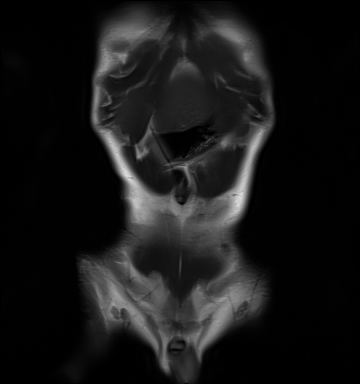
MR enterography, coronal T2-weighted HASTE.
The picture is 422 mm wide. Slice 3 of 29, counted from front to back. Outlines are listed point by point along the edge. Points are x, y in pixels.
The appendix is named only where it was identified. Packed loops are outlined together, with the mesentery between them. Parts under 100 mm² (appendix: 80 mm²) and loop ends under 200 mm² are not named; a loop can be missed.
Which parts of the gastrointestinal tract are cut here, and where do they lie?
This slice shows the stomach and the transverse colon.
The stomach is seen at outline (217, 112) (225, 131) (223, 140) (212, 147) (196, 153) (194, 157) (189, 160) (170, 160) (163, 145) (161, 135) (166, 132) (180, 132) (202, 125) (208, 120) (211, 114) (216, 114).
The transverse colon occupies outline (173, 169) (180, 169) (183, 172) (183, 180) (174, 182) (171, 179) (170, 173).